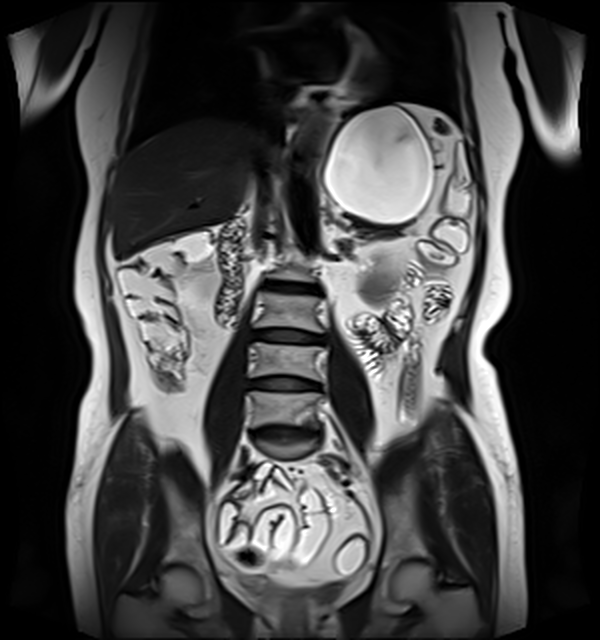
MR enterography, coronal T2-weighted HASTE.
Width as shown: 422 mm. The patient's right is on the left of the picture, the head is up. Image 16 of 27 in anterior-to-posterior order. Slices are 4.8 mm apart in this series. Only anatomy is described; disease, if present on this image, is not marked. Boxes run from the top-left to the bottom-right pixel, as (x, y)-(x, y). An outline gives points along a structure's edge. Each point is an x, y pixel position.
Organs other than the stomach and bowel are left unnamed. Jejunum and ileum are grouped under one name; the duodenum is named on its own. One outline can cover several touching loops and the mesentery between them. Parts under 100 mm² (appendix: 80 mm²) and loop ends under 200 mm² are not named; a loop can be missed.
The stomach is seen at box (320, 106)-(437, 223).
The duodenum is seen at box (214, 216)-(247, 327).
The small intestine (jejunum and ileum) lies in 2 separate regions: outline (264, 460) (277, 464) (288, 476) (303, 480) (322, 494) (331, 494) (335, 500) (337, 511) (331, 520) (329, 537) (307, 565) (298, 565) (289, 557) (283, 561) (268, 561) (253, 545) (240, 545) (230, 553) (216, 541) (220, 502) (229, 498) (236, 486) (249, 480) (254, 468), excluding the area inside outline (280, 490) (283, 490) (284, 492) (293, 492) (295, 490) (297, 492) (297, 505) (299, 506) (299, 515) (301, 516) (301, 525) (298, 523) (298, 516) (296, 515) (294, 508) (289, 503) (284, 503) (283, 501) (278, 501) (277, 503) (272, 503) (271, 505) (262, 507) (257, 512) (255, 519) (251, 523) (240, 517) (240, 514) (242, 513) (242, 504) (240, 502) (242, 500) (251, 498) (256, 502) (267, 502) (268, 500) (275, 498); outline (416, 258) (426, 272) (437, 272) (451, 286) (453, 297) (447, 313) (439, 321) (428, 325) (422, 319) (424, 290) (416, 287) (409, 292) (415, 312) (413, 333) (419, 340) (417, 361) (421, 371) (415, 386) (411, 411) (408, 411) (406, 388) (410, 366) (416, 360) (402, 357) (400, 350) (394, 349) (391, 355) (381, 358) (381, 363) (385, 366) (383, 377) (379, 381) (372, 379) (364, 371) (350, 343) (346, 333) (346, 320) (360, 312) (371, 312) (379, 316) (386, 309) (406, 264).
The ascending colon lies at outline (192, 230) (211, 230) (215, 249) (203, 261) (182, 267) (173, 278) (177, 305) (183, 310) (183, 321) (189, 326) (191, 355) (185, 362) (185, 391) (181, 395) (168, 395) (160, 393) (148, 379) (146, 348) (138, 333) (138, 322) (124, 307) (116, 272) (154, 242) (179, 238).
The transverse colon occupies box (176, 266)-(219, 315).
Descending colon, 2 separate parts: outline (410, 358) (415, 361) (409, 366) (409, 377) (407, 378) (407, 387) (405, 388) (405, 399) (407, 400) (405, 402) (405, 409) (408, 412) (412, 411) (414, 400) (416, 399) (416, 386) (420, 381) (420, 376) (423, 374) (423, 381) (421, 382) (421, 399) (419, 400) (419, 407) (415, 412) (413, 421) (407, 425) (402, 425) (396, 419) (396, 408) (398, 407) (398, 396) (400, 395) (402, 378) (404, 377) (404, 370) (406, 369) (406, 360) (409, 360); outline (458, 138) (467, 144) (467, 155) (471, 160) (473, 203) (471, 215) (467, 218) (471, 238) (469, 249) (459, 256) (453, 267) (445, 271) (426, 271) (418, 263) (414, 242) (420, 236) (427, 236) (430, 226) (442, 215) (440, 200) (448, 178) (454, 173) (454, 142).
The sigmoid colon appears in 2 parts: box (234, 548)-(265, 569); box (332, 532)-(371, 577).